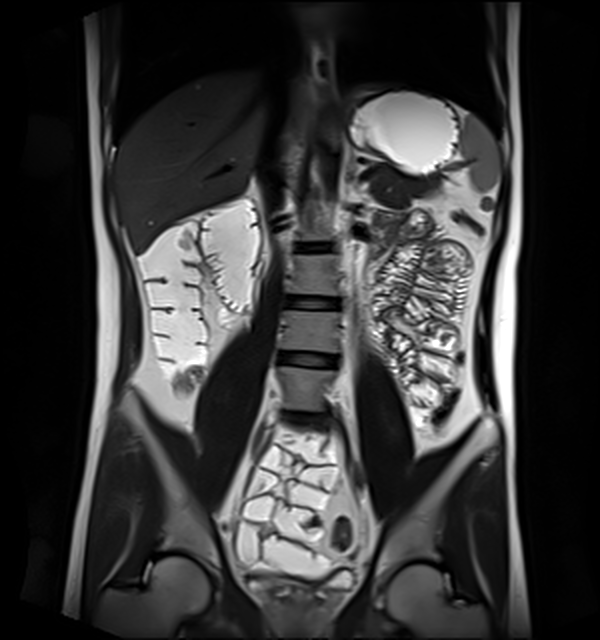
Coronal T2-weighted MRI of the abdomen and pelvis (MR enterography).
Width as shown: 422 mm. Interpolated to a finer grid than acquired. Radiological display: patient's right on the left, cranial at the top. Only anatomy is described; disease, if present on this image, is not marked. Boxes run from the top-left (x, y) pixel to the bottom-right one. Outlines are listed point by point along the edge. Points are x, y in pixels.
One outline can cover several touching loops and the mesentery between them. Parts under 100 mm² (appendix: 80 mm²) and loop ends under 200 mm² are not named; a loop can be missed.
Stomach: box (348, 90) to (461, 179).
The duodenum occupies box (196, 194) to (265, 313).
The jejunum/ileum lies in 3 separate regions: outline 222,308 232,314 247,314 249,319 245,325 236,323 233,327 222,329 218,325 218,314; box (232, 422) to (357, 591); box (350, 206) to (473, 427).
The appendix lies at box (172, 364) to (205, 395).
The ascending colon is seen at box (134, 252) to (211, 381).
The transverse colon occupies outline 186,218 199,224 199,233 195,238 195,247 203,258 199,267 179,257 140,255 160,232 169,230.
The descending colon lies in 2 separate regions: outline 454,386 461,386 461,393 455,402 449,423 445,429 436,431 432,412 438,407 444,388; outline 450,210 465,210 466,212 469,212 471,217 474,220 477,220 485,228 485,235 478,235 469,227 466,227 457,221 452,221 450,219.
The sigmoid colon is seen at box (328, 514) to (353, 553).